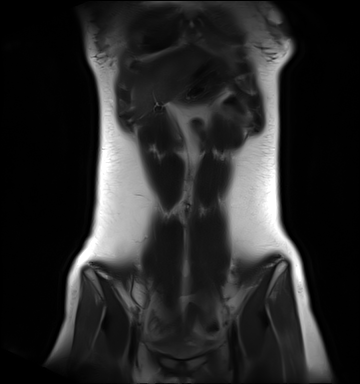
MR enterography, coronal T2-weighted HASTE: 7 images, anterior to posterior.
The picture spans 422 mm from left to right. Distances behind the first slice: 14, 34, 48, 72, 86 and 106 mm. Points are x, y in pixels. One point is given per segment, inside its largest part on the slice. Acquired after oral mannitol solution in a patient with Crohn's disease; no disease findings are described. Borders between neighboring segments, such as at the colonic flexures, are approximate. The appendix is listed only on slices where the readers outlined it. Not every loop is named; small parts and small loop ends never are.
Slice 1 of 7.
Stomach (207, 83), small bowel (137, 295), transverse colon (231, 104).
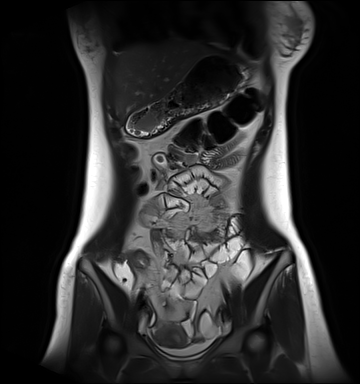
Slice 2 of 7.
Stomach (215, 79), small bowel (237, 247), cecum (123, 272), transverse colon (221, 126), sigmoid colon (241, 269).
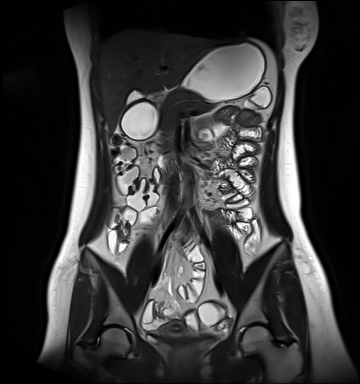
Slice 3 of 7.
Stomach (227, 73), duodenum (172, 166), small bowel (249, 215), cecum (117, 244), ascending colon (123, 216), transverse colon (140, 193), descending colon (255, 236), sigmoid colon (210, 313).
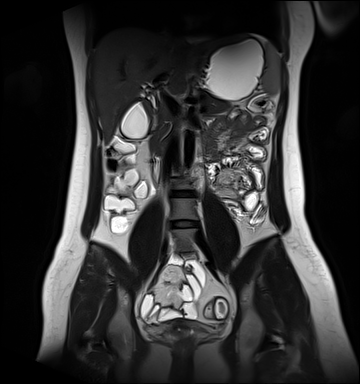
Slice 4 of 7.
Stomach (232, 72), duodenum (155, 160), small bowel (252, 196), ascending colon (117, 206), transverse colon (127, 179), descending colon (258, 103), sigmoid colon (218, 308).
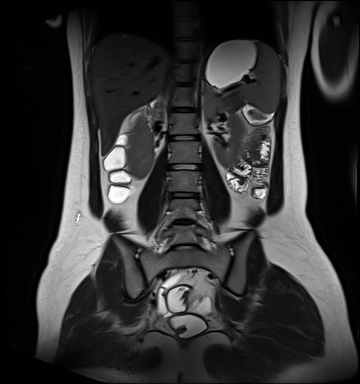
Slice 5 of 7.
Stomach (230, 61), duodenum (151, 106), small bowel (263, 151), ascending colon (114, 163), descending colon (254, 117), sigmoid colon (176, 299), rectum (186, 325).
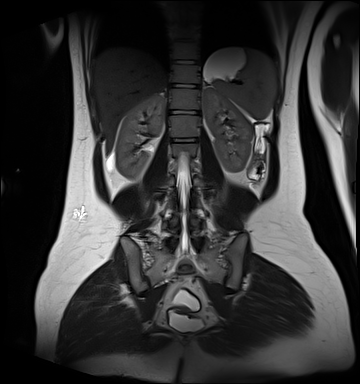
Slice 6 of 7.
Stomach (224, 64), descending colon (255, 172), sigmoid colon (181, 294), rectum (182, 318).
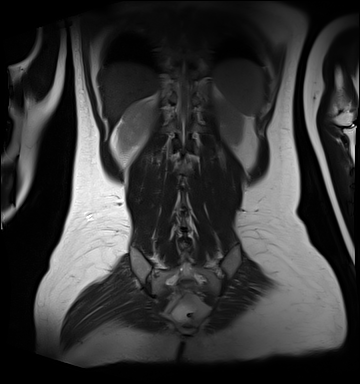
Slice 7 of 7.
Rectum (182, 312).
Course from stomach to rectum: stomach on slices 1, 2, 3, 4, 5 and 6; duodenum on slices 3, 4 and 5; small bowel on slices 1, 2, 3, 4 and 5; cecum on slices 2 and 3; ascending colon on slices 3, 4 and 5; transverse colon on slices 1, 2, 3 and 4; descending colon on slices 3, 4, 5 and 6; sigmoid colon on slices 2, 3, 4, 5 and 6; rectum on slices 5, 6 and 7.